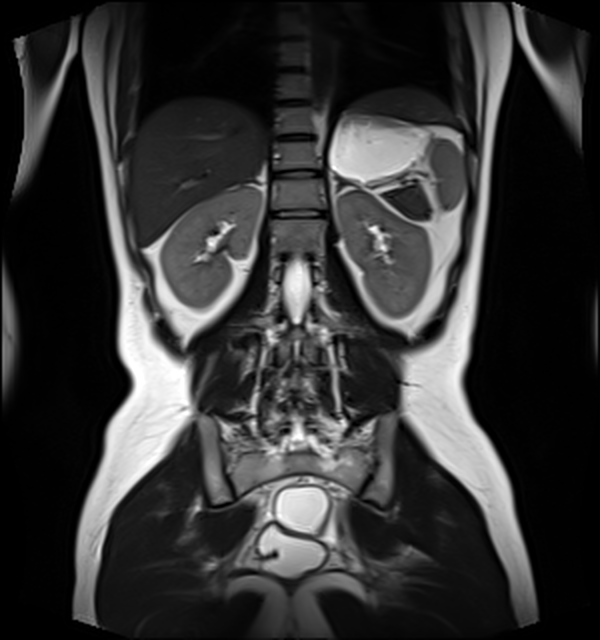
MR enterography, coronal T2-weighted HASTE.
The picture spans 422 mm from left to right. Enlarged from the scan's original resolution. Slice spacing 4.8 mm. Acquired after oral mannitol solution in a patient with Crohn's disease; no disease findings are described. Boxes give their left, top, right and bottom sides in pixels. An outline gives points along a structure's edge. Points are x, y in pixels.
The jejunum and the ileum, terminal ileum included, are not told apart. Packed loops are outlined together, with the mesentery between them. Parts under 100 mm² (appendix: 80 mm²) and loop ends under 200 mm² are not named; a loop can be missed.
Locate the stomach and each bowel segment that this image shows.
The slice passes through the stomach to the left of the midline and the rectum.
The stomach is seen at box left=326, top=114, right=429, bottom=185.
Rectum: box left=254, top=486, right=333, bottom=581.